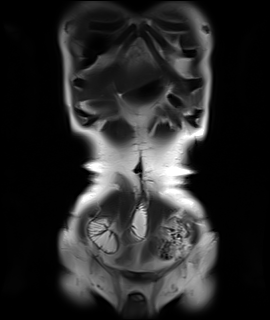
MR enterography, coronal T2-weighted HASTE: 7 slices, ordered from front to back.
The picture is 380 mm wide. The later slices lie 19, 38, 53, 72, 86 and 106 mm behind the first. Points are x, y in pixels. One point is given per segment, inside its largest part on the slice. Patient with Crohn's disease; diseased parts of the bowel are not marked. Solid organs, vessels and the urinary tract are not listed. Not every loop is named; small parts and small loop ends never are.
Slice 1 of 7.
Stomach (147, 92), small bowel (101, 237), transverse colon (175, 101), sigmoid colon (176, 230).
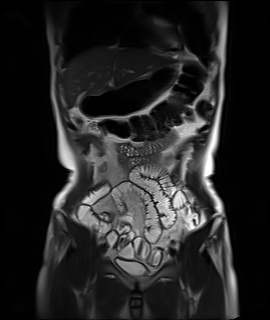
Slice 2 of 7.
Stomach (136, 96), small bowel (177, 198), transverse colon (170, 112), descending colon (201, 105), sigmoid colon (191, 217).
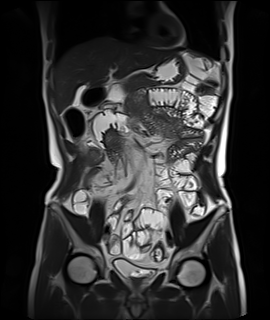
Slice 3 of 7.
Stomach (92, 97), small bowel (192, 106), ascending colon (73, 119), transverse colon (102, 122), descending colon (208, 100), sigmoid colon (158, 253).
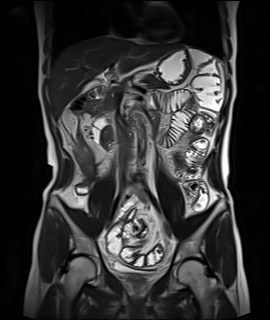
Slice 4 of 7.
Stomach (173, 69), duodenum (96, 93), small bowel (200, 145), cecum (90, 174), ascending colon (83, 153), transverse colon (200, 59), descending colon (207, 84), sigmoid colon (130, 254).
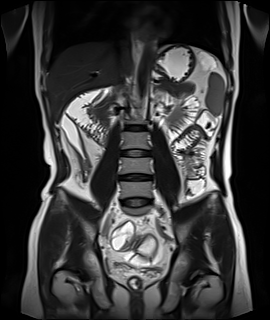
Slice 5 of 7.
Stomach (177, 63), duodenum (79, 110), small bowel (172, 136), cecum (86, 172), ascending colon (72, 133), descending colon (195, 182), sigmoid colon (140, 251), rectum (135, 283).
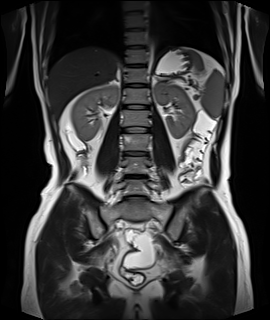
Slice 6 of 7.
Stomach (175, 62), appendix (78, 155), cecum (85, 169), ascending colon (78, 145), descending colon (190, 161), sigmoid colon (135, 238), rectum (145, 258).
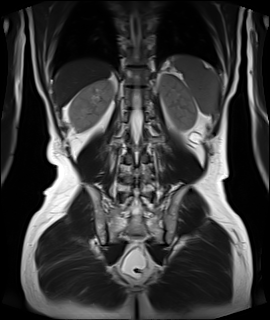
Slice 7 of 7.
Descending colon (195, 138), rectum (136, 260).
In order along the tract: stomach on slices 1, 2, 3, 4, 5 and 6; duodenum on slices 4 and 5; small bowel on slices 1, 2, 3, 4 and 5; appendix on slice 6; cecum on slices 4, 5 and 6; ascending colon on slices 3, 4, 5 and 6; transverse colon on slices 1, 2, 3 and 4; descending colon on slices 2, 3, 4, 5, 6 and 7; sigmoid colon on slices 1, 2, 3, 4, 5 and 6; rectum on slices 5, 6 and 7.